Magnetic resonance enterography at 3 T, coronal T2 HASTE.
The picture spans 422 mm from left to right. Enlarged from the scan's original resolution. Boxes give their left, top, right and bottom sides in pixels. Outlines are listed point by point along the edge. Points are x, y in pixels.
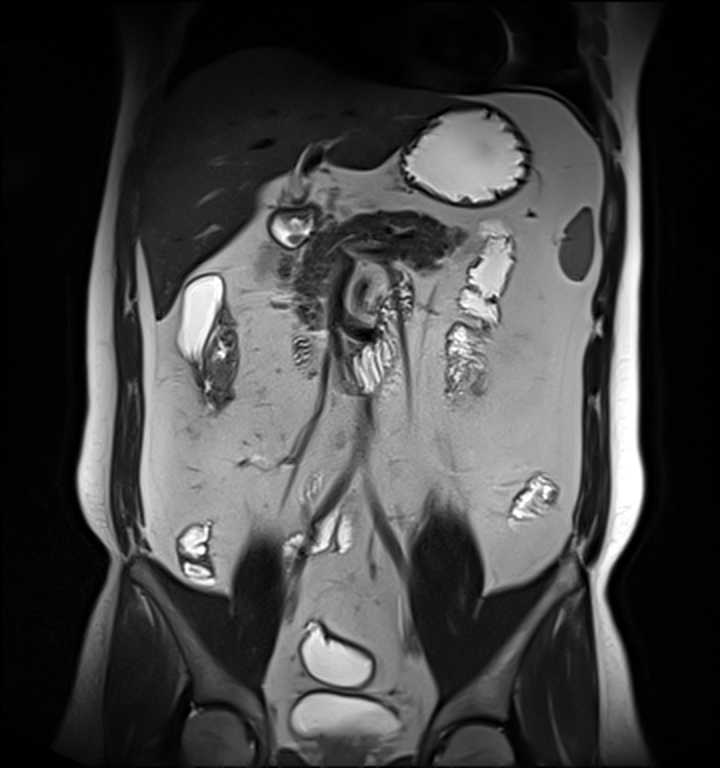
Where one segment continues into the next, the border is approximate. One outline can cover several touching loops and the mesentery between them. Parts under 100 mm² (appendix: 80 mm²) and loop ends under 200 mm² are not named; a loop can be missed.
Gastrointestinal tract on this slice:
- Stomach: box left=398, top=102, right=531, bottom=207
- Duodenum: outline (308, 202) (321, 208) (321, 219) (313, 235) (295, 251) (280, 249) (279, 269) (272, 271) (265, 281) (260, 281) (260, 254) (266, 244) (272, 243) (266, 231) (266, 218) (276, 208) (295, 208); outline (396, 270) (411, 274) (415, 292) (411, 319) (399, 340) (399, 359) (389, 366) (377, 393) (350, 393) (342, 385) (342, 360) (348, 352) (374, 341) (374, 306) (380, 296) (388, 293)
- Small intestine: box left=176, top=520, right=217, bottom=585; outline (328, 508) (351, 512) (355, 526) (355, 541) (351, 549) (347, 553) (324, 551) (306, 555) (288, 571) (282, 557) (284, 540) (294, 532) (307, 530) (312, 520); box left=292, top=336, right=313, bottom=367; box left=382, top=362, right=403, bottom=405
- Cecum: outline (226, 308) (235, 314) (235, 331) (239, 336) (237, 397) (229, 409) (208, 417) (202, 411) (202, 392) (196, 387) (194, 378) (204, 371) (208, 340) (216, 333) (216, 316)
- Ascending colon: outline (198, 272) (215, 272) (227, 282) (225, 309) (215, 316) (215, 333) (205, 344) (201, 369) (192, 367) (174, 349) (180, 288)
- Descending colon: outline (482, 218) (499, 218) (511, 228) (515, 267) (501, 296) (501, 321) (489, 342) (489, 389) (481, 401) (458, 411) (444, 395) (442, 338) (456, 319) (456, 296) (466, 281) (466, 268) (482, 245) (478, 233); box left=508, top=474, right=557, bottom=529
- Sigmoid colon: box left=298, top=618, right=375, bottom=691